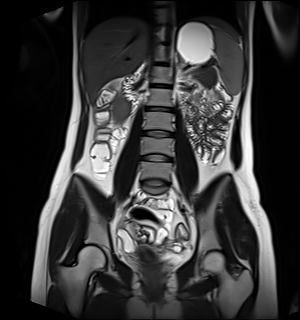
Magnetic resonance enterography at 3 T, coronal T2 HASTE.
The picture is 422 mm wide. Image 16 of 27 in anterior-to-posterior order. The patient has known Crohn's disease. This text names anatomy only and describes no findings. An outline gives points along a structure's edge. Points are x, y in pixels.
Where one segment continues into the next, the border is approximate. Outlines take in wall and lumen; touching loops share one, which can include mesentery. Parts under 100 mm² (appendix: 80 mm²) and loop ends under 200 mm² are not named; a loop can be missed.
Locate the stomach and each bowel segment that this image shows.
The slice passes through the stomach to the left of the midline, the duodenum, the small intestine on both sides of the midline, the ascending colon to the right of the midline, the descending colon to the left of the midline and the sigmoid colon on both sides of the midline.
Stomach: outline (193, 20) (203, 22) (210, 27) (213, 32) (215, 44) (214, 56) (206, 63) (199, 66) (192, 66) (185, 63) (175, 49) (177, 30) (184, 23).
The duodenum occupies outline (144, 61) (147, 62) (147, 65) (142, 72) (141, 76) (132, 88) (137, 96) (138, 102) (134, 111) (132, 112) (133, 106) (131, 102) (122, 94) (121, 84) (124, 78) (133, 73).
The small intestine appears in 3 parts: outline (119, 127) (125, 127) (127, 129) (127, 132) (125, 137) (119, 142) (115, 151) (112, 151) (109, 140) (111, 137) (112, 131); outline (140, 191) (143, 192) (147, 197) (157, 199) (171, 198) (174, 202) (173, 217) (168, 224) (169, 231) (167, 238) (161, 244) (139, 241) (134, 251) (126, 252) (122, 248) (118, 247) (116, 234) (117, 229) (126, 227) (123, 224) (124, 221) (133, 221) (141, 225) (151, 226) (155, 229) (158, 229) (166, 223) (147, 206) (143, 204) (136, 204) (136, 197), minus the area inside outline (126, 228) (129, 228) (133, 232) (133, 235) (134, 236) (134, 237) (135, 238) (134, 238) (133, 237) (133, 236) (130, 233) (130, 232); outline (196, 86) (200, 89) (207, 90) (211, 94) (215, 93) (218, 98) (225, 104) (233, 105) (232, 116) (229, 120) (227, 138) (207, 163) (203, 163) (200, 160) (189, 141) (185, 129) (184, 113) (180, 104) (181, 94) (183, 92) (190, 92).
The ascending colon is seen at outline (107, 87) (116, 91) (116, 94) (109, 103) (108, 108) (110, 113) (109, 123) (111, 125) (111, 131) (107, 142) (111, 151) (111, 158) (110, 166) (105, 177) (101, 180) (98, 180) (91, 167) (89, 155) (90, 147) (94, 141) (93, 135) (95, 129) (92, 118) (92, 110) (100, 92).
The descending colon lies in 2 separate regions: outline (224, 142) (225, 144) (225, 154) (220, 163) (212, 167) (211, 165) (213, 156) (221, 148); outline (218, 82) (220, 82) (225, 90) (232, 96) (231, 101) (225, 103) (219, 98) (214, 90) (214, 87).
Sigmoid colon, 2 separate parts: outline (134, 207) (143, 207) (148, 209) (161, 221) (162, 224) (157, 225) (149, 220) (137, 220) (132, 218) (129, 212); outline (179, 222) (183, 223) (185, 227) (189, 231) (190, 237) (186, 241) (177, 240) (174, 236) (175, 227).